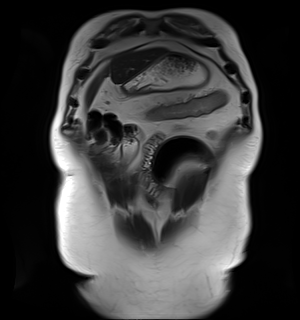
Coronal T2-weighted single-shot (HASTE) MR enterography: 4 images, anterior to posterior.
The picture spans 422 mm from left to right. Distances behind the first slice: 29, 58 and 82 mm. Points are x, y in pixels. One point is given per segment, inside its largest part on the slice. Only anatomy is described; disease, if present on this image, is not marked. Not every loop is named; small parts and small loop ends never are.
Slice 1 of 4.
Stomach (176, 71), small intestine (133, 146), transverse colon (198, 106), sigmoid colon (177, 148).
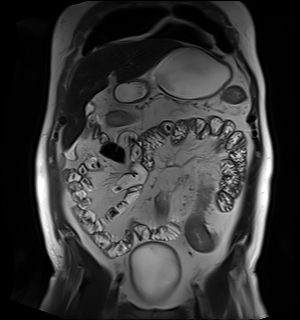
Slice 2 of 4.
Stomach (188, 73), small intestine (77, 177), transverse colon (235, 95), sigmoid colon (196, 231).
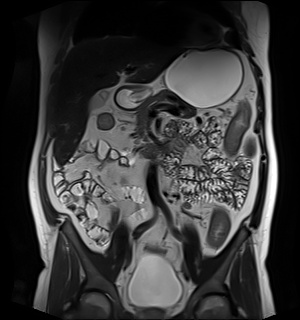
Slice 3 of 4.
Stomach (205, 78), duodenum (162, 149), small intestine (192, 186), ascending colon (106, 121), descending colon (236, 130), sigmoid colon (214, 240).
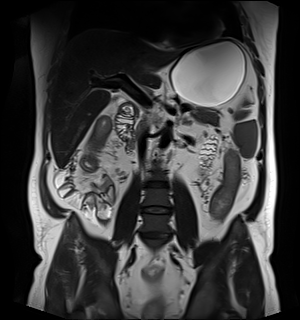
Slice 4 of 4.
Stomach (208, 76), duodenum (125, 120), small intestine (58, 184), ascending colon (89, 162), descending colon (221, 203), sigmoid colon (154, 271), rectum (154, 309).
Summary: stomach on slices 1, 2, 3 and 4; duodenum on slices 3 and 4; small intestine on slices 1, 2, 3 and 4; ascending colon on slices 3 and 4; transverse colon on slices 1 and 2; descending colon on slices 3 and 4; sigmoid colon on slices 1, 2, 3 and 4; rectum on slice 4.